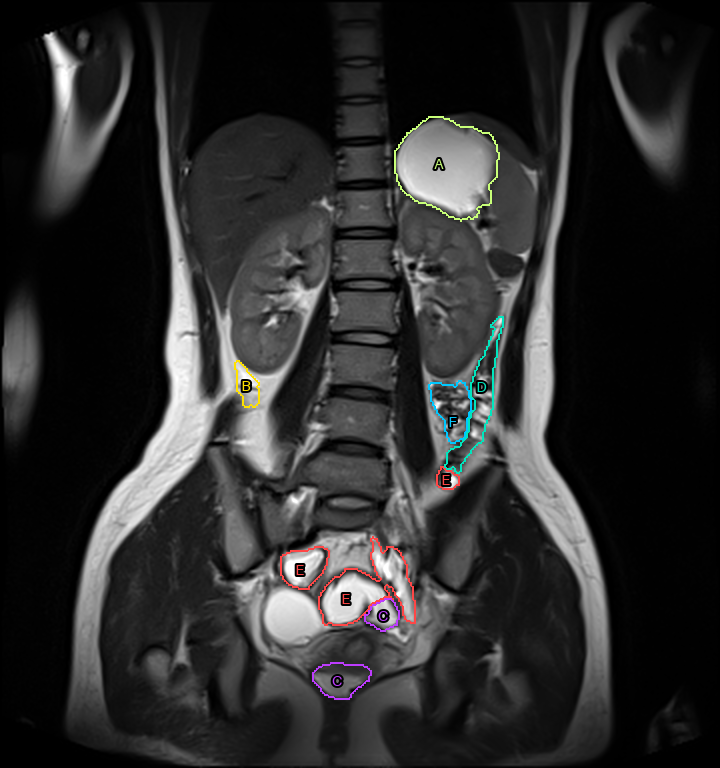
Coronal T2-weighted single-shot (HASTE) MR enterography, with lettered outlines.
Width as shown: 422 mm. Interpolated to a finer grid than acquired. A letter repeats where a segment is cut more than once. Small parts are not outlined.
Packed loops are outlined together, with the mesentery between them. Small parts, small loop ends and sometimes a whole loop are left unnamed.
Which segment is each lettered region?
A: stomach
B: ascending colon
C: rectum
D: descending colon
E: sigmoid colon
F: small intestine